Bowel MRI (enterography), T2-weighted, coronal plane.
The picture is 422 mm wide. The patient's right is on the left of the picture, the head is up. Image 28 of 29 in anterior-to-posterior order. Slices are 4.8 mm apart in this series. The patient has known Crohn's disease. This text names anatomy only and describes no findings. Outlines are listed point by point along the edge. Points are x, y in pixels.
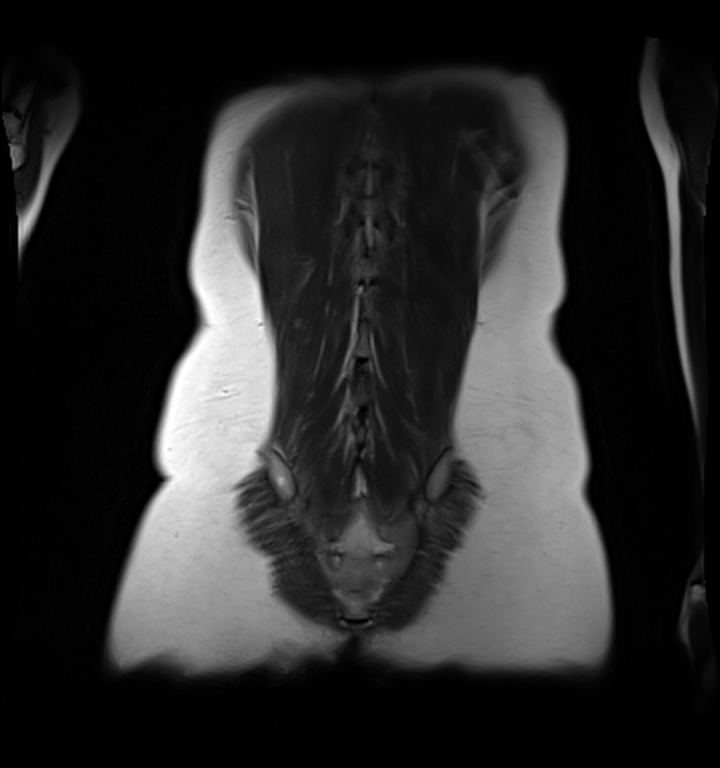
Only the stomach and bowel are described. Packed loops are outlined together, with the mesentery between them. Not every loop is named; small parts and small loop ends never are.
No stomach, small bowel, colon or rectum is identified on this slice.